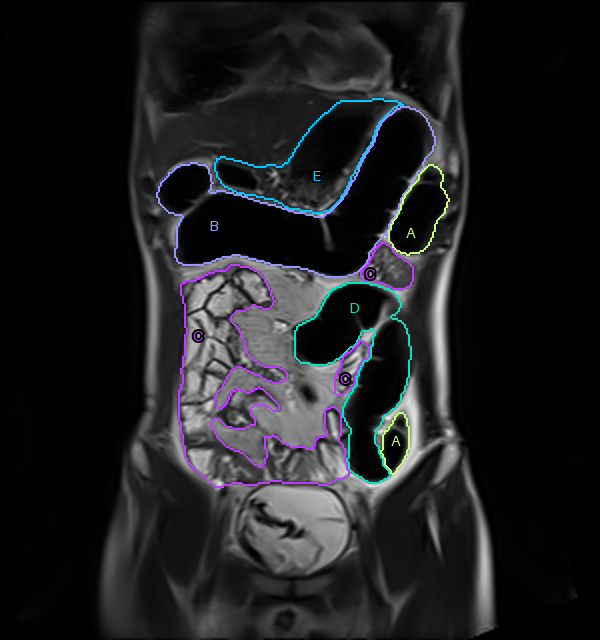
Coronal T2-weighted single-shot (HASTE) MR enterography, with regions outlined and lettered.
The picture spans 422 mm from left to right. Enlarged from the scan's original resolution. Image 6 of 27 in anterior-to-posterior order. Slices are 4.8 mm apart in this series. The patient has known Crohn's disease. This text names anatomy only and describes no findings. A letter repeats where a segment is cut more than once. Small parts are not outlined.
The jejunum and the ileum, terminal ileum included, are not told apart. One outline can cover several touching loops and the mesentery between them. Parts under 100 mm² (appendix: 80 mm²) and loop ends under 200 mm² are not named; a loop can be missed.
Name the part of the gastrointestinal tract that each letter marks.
A: descending colon
B: transverse colon
C: jejunum/ileum
D: sigmoid colon
E: stomach